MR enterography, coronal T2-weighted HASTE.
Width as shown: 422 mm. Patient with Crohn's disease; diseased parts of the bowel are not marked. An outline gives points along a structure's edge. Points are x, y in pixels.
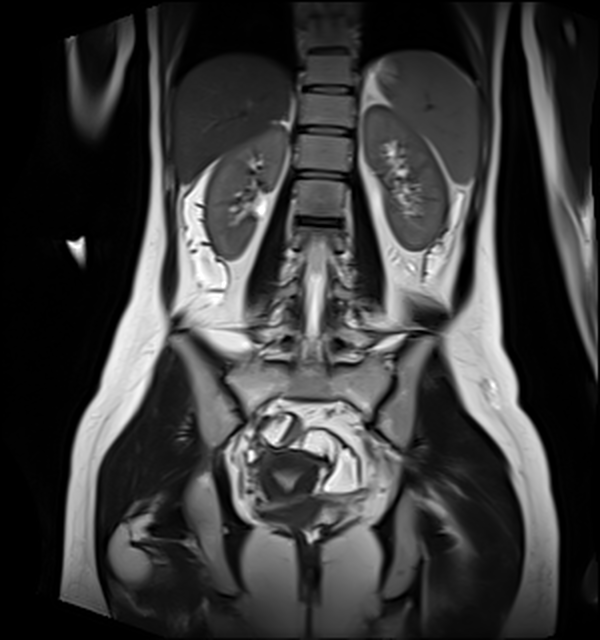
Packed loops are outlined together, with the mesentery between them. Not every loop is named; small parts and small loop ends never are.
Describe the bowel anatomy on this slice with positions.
Seen on this image: the stomach to the left of the midline, the ascending colon to the right of the midline, the descending colon to the left of the midline, the sigmoid colon on both sides of the midline and the rectum.
The stomach lies at outline (382, 56) (389, 56) (389, 63) (379, 74) (381, 101) (376, 101) (364, 91) (364, 74) (366, 68).
The ascending colon is seen at outline (204, 172) (209, 172) (203, 190) (205, 229) (215, 253) (229, 268) (229, 285) (219, 303) (208, 303) (194, 279) (180, 215) (182, 196).
The descending colon occupies outline (456, 190) (465, 192) (465, 201) (459, 221) (451, 230) (451, 253) (441, 273) (424, 287) (420, 281) (422, 258) (426, 250) (439, 242) (446, 233) (452, 194).
The sigmoid colon occupies outline (280, 412) (297, 414) (304, 428) (323, 426) (341, 436) (361, 460) (361, 489) (347, 495) (326, 493) (322, 489) (322, 482) (328, 475) (325, 461) (301, 449) (270, 447) (260, 437) (258, 428) (264, 420).
The rectum lies at outline (324, 502) (337, 504) (343, 510) (343, 517) (326, 529) (315, 543) (306, 543) (298, 530) (314, 517) (316, 510).